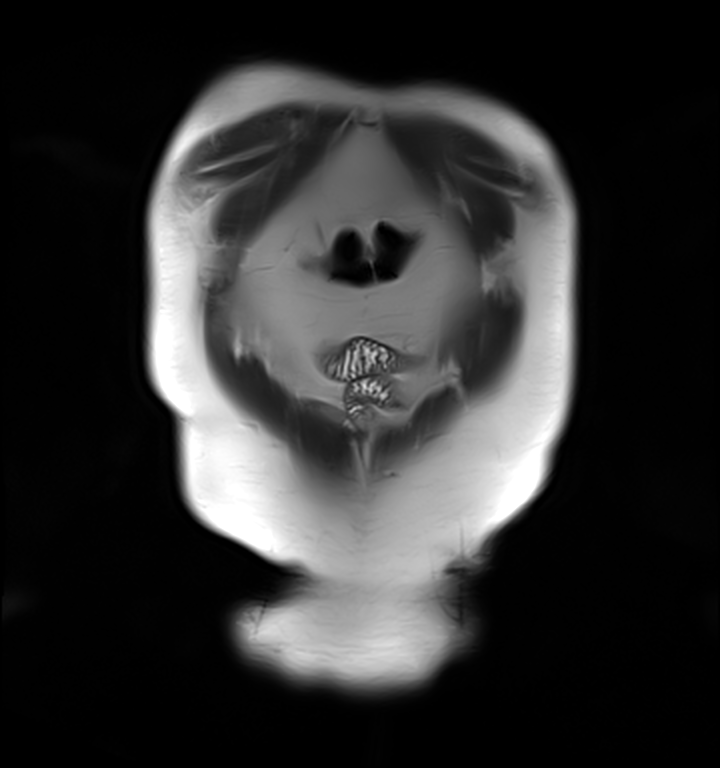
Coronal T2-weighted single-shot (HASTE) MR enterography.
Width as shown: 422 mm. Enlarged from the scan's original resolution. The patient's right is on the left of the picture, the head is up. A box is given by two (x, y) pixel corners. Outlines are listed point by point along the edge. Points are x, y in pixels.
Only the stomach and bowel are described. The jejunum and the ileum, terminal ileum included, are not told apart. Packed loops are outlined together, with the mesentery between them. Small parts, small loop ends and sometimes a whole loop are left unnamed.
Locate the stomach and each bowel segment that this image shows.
The small intestine (jejunum and ileum) lies at box (322, 336)-(399, 429).
Transverse colon: box (302, 220)-(421, 289).